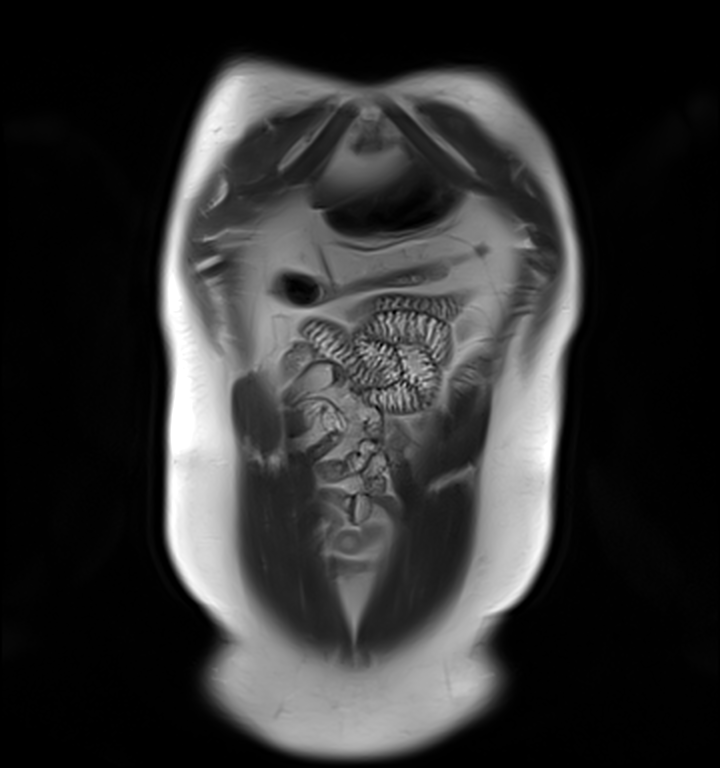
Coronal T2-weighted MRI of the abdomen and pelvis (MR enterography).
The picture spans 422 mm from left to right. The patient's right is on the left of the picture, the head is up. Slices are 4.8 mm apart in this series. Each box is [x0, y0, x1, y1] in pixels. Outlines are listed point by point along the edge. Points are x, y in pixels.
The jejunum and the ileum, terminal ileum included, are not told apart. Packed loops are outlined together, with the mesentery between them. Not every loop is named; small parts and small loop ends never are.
The stomach lies at outline 414,170 433,174 448,188 457,190 461,196 459,207 421,231 389,239 356,237 328,225 326,216 330,210 383,194 388,184.
The small intestine appears in 3 parts: outline 458,292 465,294 465,303 453,319 441,320 451,328 453,355 449,367 441,368 441,383 431,405 385,418 386,428 395,424 396,418 405,428 407,449 401,457 409,472 409,499 402,501 396,495 392,472 382,469 377,475 385,478 383,493 369,500 367,519 352,525 345,511 335,503 322,503 316,494 322,488 343,488 350,496 369,492 364,487 366,480 359,471 349,479 335,481 316,477 314,466 320,462 308,459 306,452 326,434 338,430 322,427 321,413 310,421 297,405 284,401 284,388 304,370 298,369 291,377 284,375 282,356 292,344 308,341 300,333 302,322 308,318 341,326 351,342 356,326 348,319 348,310 362,300 382,294 455,298, minus the area inside outline 314,348 317,350 317,353 320,356 323,356 325,359 318,359 317,361 314,361 314,358 316,357 316,352 314,351 and outline 348,378 347,389 365,404 357,410 357,415 363,420 361,431 365,435 357,444 359,449 348,451 345,459 324,459 342,443 344,438 338,432 345,430 348,422 331,399 323,395 306,398 332,384 341,386; outline 322,510 335,512 344,532 361,532 366,526 377,524 381,526 381,537 367,547 358,545 355,551 342,553 339,547 326,543 328,532 316,519; box [446, 358, 489, 421].
The transverse colon lies at outline 462,254 467,257 457,263 448,263 441,279 415,287 366,289 332,297 327,303 315,307 290,307 276,299 268,289 272,276 282,268 307,272 325,280 332,288 339,288 368,278 389,276 400,268 428,262 441,264 446,258.